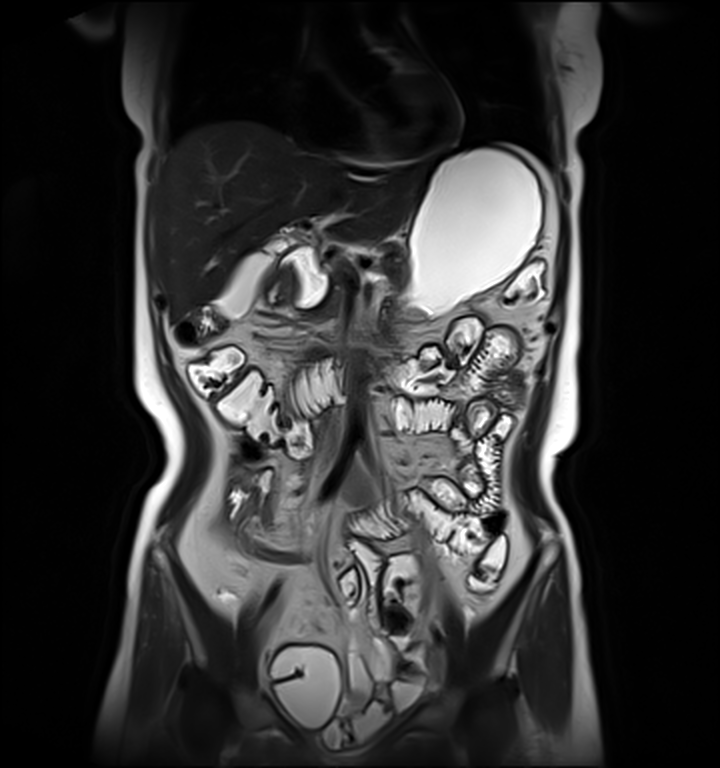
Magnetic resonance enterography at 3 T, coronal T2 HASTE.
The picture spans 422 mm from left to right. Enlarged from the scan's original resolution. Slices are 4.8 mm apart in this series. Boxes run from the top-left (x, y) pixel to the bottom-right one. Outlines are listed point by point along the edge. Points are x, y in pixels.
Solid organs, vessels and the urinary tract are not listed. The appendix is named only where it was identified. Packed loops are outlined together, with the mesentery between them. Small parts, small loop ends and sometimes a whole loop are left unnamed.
This slice shows the stomach on both sides, the duodenum, the small intestine on both sides, the appendix on the right side, the cecum on the right side, the ascending colon on the right side, the transverse colon on both sides, the descending colon on the left side and the sigmoid colon.
{"stomach": "box (264, 264) to (297, 309); box (392, 144) to (545, 323)", "duodenum": "outline 302,242 319,248 321,259 331,272 331,293 327,301 311,311 294,309 292,302 298,297 296,272 285,263 276,263 280,250; outline 382,296 391,300 387,321 397,332 401,359 387,364 385,379 366,379 363,371 359,379 352,377 345,405 318,415 313,423 294,415 286,401 286,384 292,372 295,374 306,362 332,350 339,350 348,360 352,350 367,350 371,354 374,348 370,334 378,331", "small intestine": "outline 268,462 277,472 271,496 273,523 269,529 254,507 260,494 250,481 250,476; outline 494,324 519,330 523,357 517,367 527,385 523,405 515,416 517,425 501,452 501,493 505,501 481,518 481,529 489,536 489,543 473,563 458,563 449,553 438,551 430,533 432,528 421,521 410,525 393,543 373,542 385,556 377,574 375,594 379,627 384,634 403,634 410,640 425,642 429,683 417,701 396,713 371,739 345,751 330,751 324,747 319,731 312,733 300,727 272,695 268,681 272,652 286,642 329,644 343,662 339,674 341,693 331,717 343,720 350,712 366,709 370,700 358,699 348,691 348,642 352,638 359,640 357,651 369,664 376,630 366,617 370,592 365,594 357,615 348,619 348,608 344,607 336,585 336,576 350,562 358,563 342,545 342,520 350,510 365,508 386,494 405,490 422,474 456,471 458,456 452,451 450,438 439,433 404,435 390,415 390,400 394,394 441,396 448,382 478,357 488,328", "appendix": "outline 244,520 247,520 247,523 243,533 264,548 273,548 278,552 309,554 311,563 309,565 278,565 277,563 264,561 253,553 242,551 234,543 232,530", "cecum": "box (214, 476) to (257, 531)", "ascending colon": "outline 240,436 261,444 263,448 263,459 251,464 251,475 247,479 228,473 228,454 236,451 234,440", "transverse colon": "box (172, 304) to (229, 347); outline 222,344 239,344 247,352 245,365 259,366 265,377 275,382 279,409 291,412 313,428 315,451 307,463 288,459 277,445 270,445 265,439 254,441 243,431 228,431 198,397 188,381 186,364; outline 464,312 483,314 489,326 477,357 467,367 460,367 437,395 398,395 388,391 384,381 388,366 411,356 426,340 441,342 450,320; outline 530,258 547,258 547,299 533,307 504,309 498,305 502,290", "descending colon": "outline 496,510 507,512 505,531 509,538 509,565 499,581 482,577 472,569 490,543 490,536 482,527 482,518", "sigmoid colon": "box (376, 548) to (421, 635); outline 474,570 478,576 497,582 497,589 485,603 472,603 464,587 466,576"}